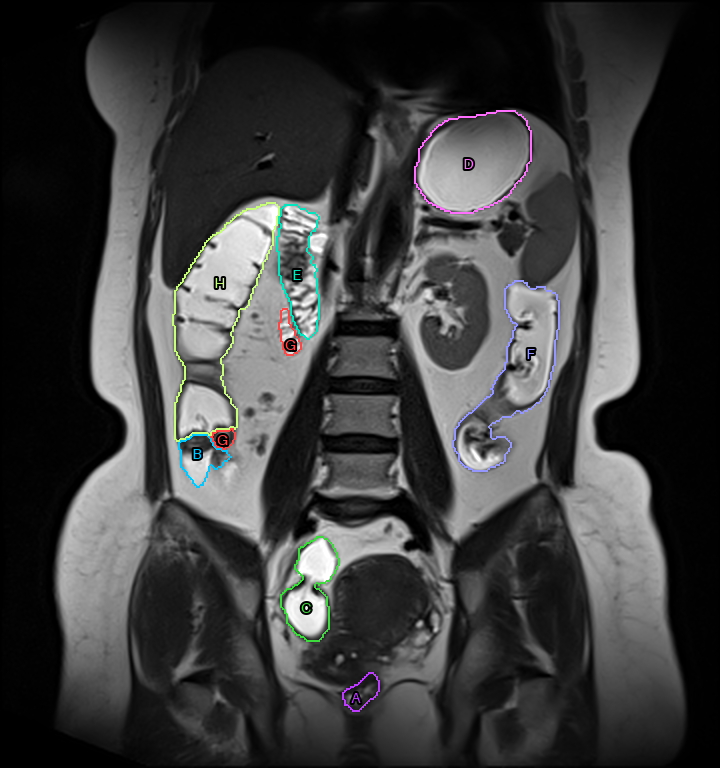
Bowel MRI (enterography), T2-weighted, coronal plane, with lettered outlines.
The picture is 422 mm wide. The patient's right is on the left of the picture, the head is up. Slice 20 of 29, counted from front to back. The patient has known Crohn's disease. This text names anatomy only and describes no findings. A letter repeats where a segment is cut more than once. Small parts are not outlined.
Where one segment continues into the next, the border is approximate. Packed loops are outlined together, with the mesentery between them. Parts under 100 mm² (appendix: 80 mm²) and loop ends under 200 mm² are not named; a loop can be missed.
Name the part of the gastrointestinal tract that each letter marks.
A: rectum
B: cecum
C: sigmoid colon
D: stomach
E: duodenum
F: descending colon
G: jejunum/ileum
H: ascending colon